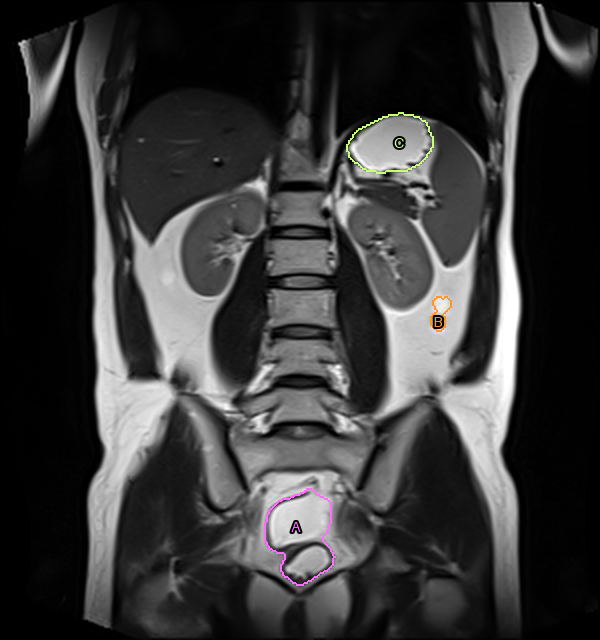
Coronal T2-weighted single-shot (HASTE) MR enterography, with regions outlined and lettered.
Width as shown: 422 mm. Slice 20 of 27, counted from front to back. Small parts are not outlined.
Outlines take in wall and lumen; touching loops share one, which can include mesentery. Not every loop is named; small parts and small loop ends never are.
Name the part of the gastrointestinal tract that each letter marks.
A: rectum
B: descending colon
C: stomach